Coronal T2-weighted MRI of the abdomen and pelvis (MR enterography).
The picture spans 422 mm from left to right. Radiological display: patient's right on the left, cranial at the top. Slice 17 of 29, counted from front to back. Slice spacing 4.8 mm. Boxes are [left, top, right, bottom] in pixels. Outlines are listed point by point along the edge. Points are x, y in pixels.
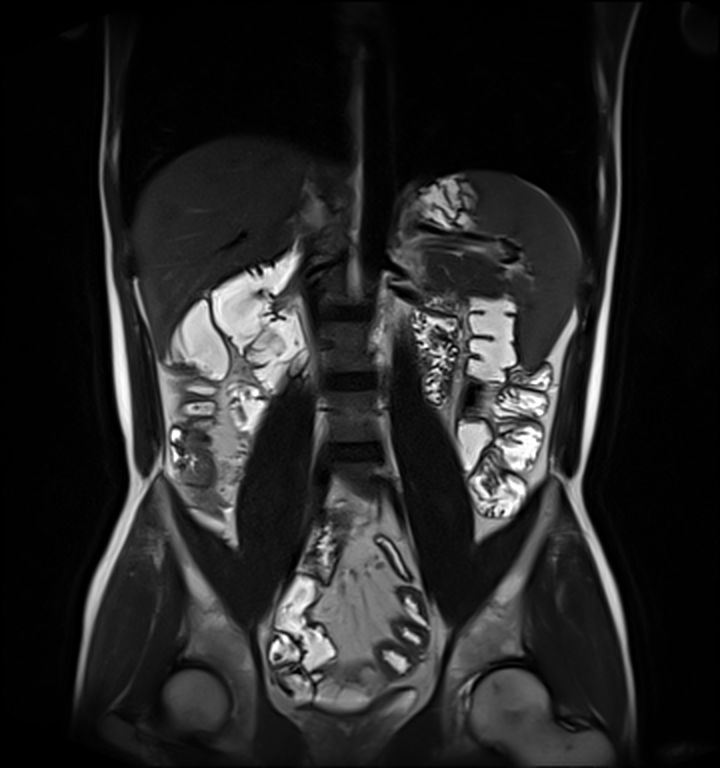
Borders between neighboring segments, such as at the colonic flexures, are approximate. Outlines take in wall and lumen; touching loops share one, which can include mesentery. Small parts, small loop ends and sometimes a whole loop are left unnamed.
The slice passes through the stomach on the patient's left, the duodenum on the patient's right, the jejunum/ileum on both sides of the midline, the cecum on the patient's right, the ascending colon on the patient's right, the descending colon on the patient's left and the sigmoid colon.
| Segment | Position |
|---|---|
| stomach | box [418, 172, 479, 233] |
| duodenum | outline 296,240 303,250 303,263 289,287 277,298 277,307 299,312 311,352 311,375 307,381 288,379 275,395 268,395 254,381 250,366 220,333 210,292 222,278 250,264 275,258 |
| jejunum/ileum | box [228, 380, 267, 433]; outline 330,512 343,512 349,525 333,530 339,563 331,585 321,588 309,617 325,626 337,648 336,672 343,674 360,664 377,664 391,680 369,707 355,713 336,713 294,703 280,689 266,661 266,644 278,600 298,564 324,533 324,520; outline 378,532 383,532 391,543 395,544 399,557 413,576 413,581 400,579 394,573 392,560 374,541; box [408, 294, 463, 407]; outline 542,362 551,364 553,379 549,407 541,418 543,443 531,469 523,472 525,497 505,517 484,517 470,493 468,476 478,469 494,439 488,406 518,366 535,368 |
| cecum | outline 186,444 195,446 203,461 215,470 213,493 219,498 217,517 198,507 192,490 180,481 172,467 170,454 174,448 |
| ascending colon | outline 200,296 209,296 217,329 231,354 229,373 215,394 217,413 209,430 213,467 204,461 195,445 178,445 170,453 168,430 178,403 176,384 180,378 160,363 174,326 |
| descending colon | outline 474,294 507,294 517,302 517,365 509,370 503,385 487,388 481,407 471,412 472,416 489,420 493,439 481,452 475,469 466,473 458,453 454,422 464,385 462,368 470,335 466,325 468,298 |
| sigmoid colon | outline 398,586 415,588 421,594 427,645 413,671 390,679 374,661 372,648 394,635 390,622 404,609 394,593 |